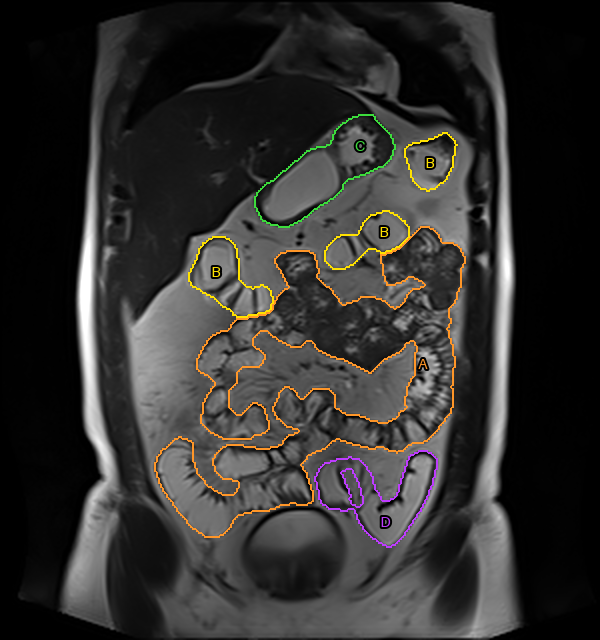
MR enterography, coronal T2-weighted HASTE, with lettered outlines.
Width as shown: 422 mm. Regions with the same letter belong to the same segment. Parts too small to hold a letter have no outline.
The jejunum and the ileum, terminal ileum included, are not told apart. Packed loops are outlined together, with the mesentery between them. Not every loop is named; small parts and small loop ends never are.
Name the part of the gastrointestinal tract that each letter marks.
A: jejunum/ileum
B: transverse colon
C: stomach
D: sigmoid colon